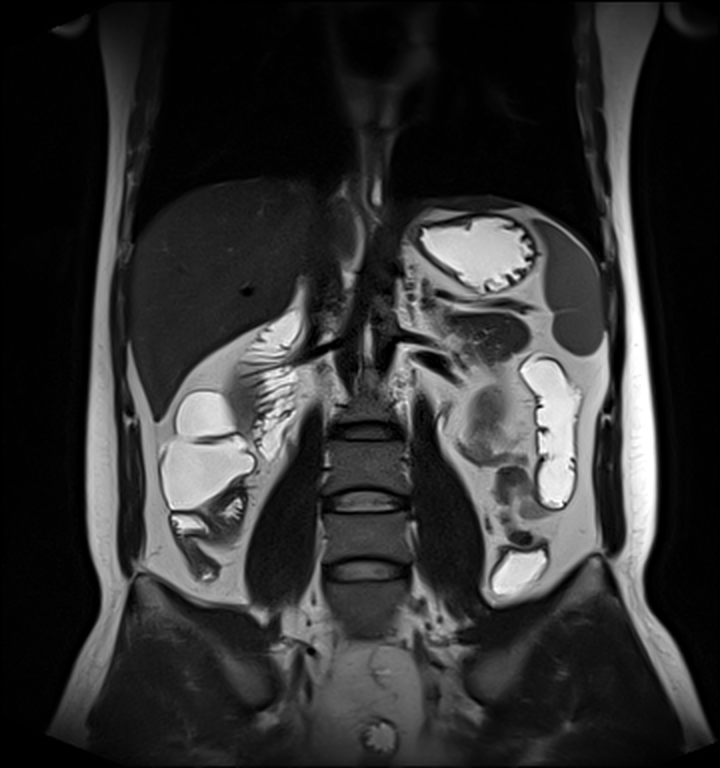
Coronal T2-weighted single-shot (HASTE) MR enterography.
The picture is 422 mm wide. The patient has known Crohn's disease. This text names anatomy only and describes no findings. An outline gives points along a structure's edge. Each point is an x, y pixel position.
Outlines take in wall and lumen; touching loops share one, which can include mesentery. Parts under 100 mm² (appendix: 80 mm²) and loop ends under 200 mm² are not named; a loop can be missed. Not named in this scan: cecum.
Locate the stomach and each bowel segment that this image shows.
The slice passes through the stomach on the left side, the duodenum on the right side, the jejunum/ileum on both sides, the ascending colon on the right side, the descending colon on the left side and the rectum.
The stomach lies at outline 468,214 505,214 529,230 539,255 523,281 501,293 478,295 422,257 414,245 414,232 420,224.
The duodenum lies at outline 286,310 299,310 301,314 301,333 287,354 287,361 297,372 295,413 287,428 283,453 266,461 252,441 254,400 250,390 242,385 236,366 260,328.
The jejunum/ileum appears in 2 parts: outline 240,484 249,488 249,511 239,541 235,545 208,543 193,533 187,538 221,566 215,579 198,581 190,575 188,562 166,525 168,516 164,512 168,511 166,508 199,506 210,496 225,496 230,486; outline 488,406 493,418 493,431 489,432 493,445 527,456 531,491 527,497 514,497 509,505 500,505 492,495 496,468 478,467 462,455 462,444 472,435.
Ascending colon: outline 196,388 217,390 227,398 237,431 247,440 257,465 245,483 230,485 225,495 210,495 191,507 166,507 158,487 158,444 172,435 172,418 182,396.
The descending colon appears in 2 parts: outline 516,532 545,538 549,542 549,565 545,573 521,593 498,597 490,591 488,578 498,559 500,546 509,544; outline 534,352 559,360 569,379 581,390 583,403 577,424 577,485 571,501 559,511 522,517 520,508 532,501 538,454 534,443 536,400 520,379 518,364.
The rectum occupies outline 374,718 391,720 399,732 397,751 385,759 376,759 360,743 360,730.